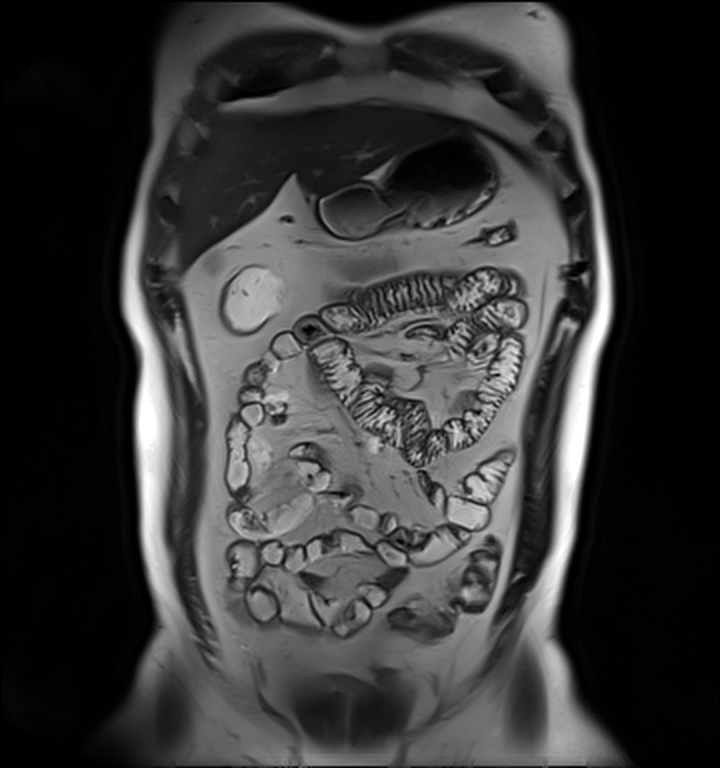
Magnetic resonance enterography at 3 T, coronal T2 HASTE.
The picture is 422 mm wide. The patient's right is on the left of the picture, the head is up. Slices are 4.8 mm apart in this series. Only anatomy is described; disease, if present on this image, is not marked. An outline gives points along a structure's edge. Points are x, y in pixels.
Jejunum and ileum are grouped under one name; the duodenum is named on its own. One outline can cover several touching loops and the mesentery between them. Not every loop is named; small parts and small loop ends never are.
The stomach is seen at outline (456, 132) (477, 138) (499, 170) (497, 195) (485, 209) (453, 225) (435, 229) (400, 225) (359, 241) (334, 239) (316, 221) (314, 204) (320, 194) (352, 182) (379, 184) (388, 166) (406, 152).
Small intestine, 3 separate parts: outline (480, 266) (491, 266) (498, 272) (511, 268) (527, 284) (527, 295) (521, 298) (527, 306) (527, 323) (521, 329) (501, 330) (502, 334) (517, 332) (523, 342) (521, 379) (517, 389) (505, 396) (503, 407) (493, 412) (489, 433) (445, 455) (438, 453) (425, 465) (402, 459) (393, 441) (384, 441) (381, 451) (374, 453) (368, 447) (372, 432) (358, 425) (352, 412) (324, 383) (320, 375) (324, 368) (310, 359) (308, 347) (291, 359) (282, 357) (277, 371) (267, 374) (261, 389) (264, 394) (287, 394) (285, 417) (276, 423) (266, 413) (253, 428) (271, 450) (271, 465) (249, 501) (236, 499) (226, 481) (224, 428) (230, 416) (240, 415) (238, 394) (246, 387) (244, 374) (250, 362) (262, 361) (274, 334) (291, 330) (300, 316) (317, 314) (322, 306) (333, 304) (336, 288) (369, 288) (414, 272) (473, 272), excluding the area inside outline (410, 308) (415, 308) (420, 314) (437, 310) (442, 318) (463, 318) (448, 325) (447, 329) (435, 317) (408, 321) (401, 326) (399, 333) (408, 340) (429, 340) (443, 346) (427, 358) (430, 366) (446, 358) (457, 360) (462, 356) (467, 358) (465, 363) (472, 370) (485, 366) (485, 373) (471, 388) (479, 407) (462, 411) (457, 419) (446, 419) (443, 427) (432, 429) (432, 420) (426, 415) (428, 408) (423, 401) (402, 399) (388, 389) (394, 377) (391, 367) (370, 363) (362, 371) (346, 340) (330, 335) (342, 330) (347, 334) (377, 328) (391, 320) (394, 314); outline (300, 442) (317, 448) (317, 463) (325, 466) (329, 474) (327, 491) (345, 490) (351, 501) (345, 507) (336, 507) (331, 501) (314, 505) (295, 529) (271, 538) (290, 546) (303, 546) (306, 540) (327, 536) (336, 528) (361, 534) (372, 548) (380, 540) (389, 540) (377, 529) (352, 523) (350, 512) (358, 504) (380, 516) (386, 512) (397, 514) (399, 525) (408, 530) (412, 526) (419, 526) (424, 532) (433, 530) (448, 518) (424, 497) (416, 477) (418, 470) (427, 472) (444, 492) (455, 496) (462, 491) (462, 478) (494, 452) (509, 448) (513, 450) (513, 461) (503, 472) (495, 499) (483, 504) (491, 515) (469, 545) (435, 567) (406, 563) (407, 573) (399, 587) (387, 596) (385, 607) (370, 609) (367, 619) (355, 631) (338, 633) (331, 625) (319, 629) (292, 625) (277, 613) (271, 621) (262, 623) (244, 609) (244, 592) (228, 583) (234, 574) (226, 561) (226, 548) (244, 539) (226, 519) (228, 504) (249, 506) (255, 519) (261, 520) (268, 510) (285, 506) (294, 496) (305, 494) (306, 484) (314, 478) (300, 469) (299, 455) (290, 455), excluding the area inside outline (364, 550) (375, 550) (379, 559) (391, 567) (378, 573) (373, 581) (358, 581) (355, 586) (357, 599) (347, 604) (343, 617) (336, 617) (340, 609) (338, 602) (320, 595) (326, 578) (300, 570) (309, 568) (322, 556); outline (368, 258) (387, 258) (391, 267) (373, 279) (360, 279) (336, 269) (340, 260) (349, 262).
The transverse colon lies in 2 separate regions: outline (246, 264) (261, 264) (275, 274) (283, 282) (285, 301) (281, 313) (253, 335) (230, 335) (218, 321) (218, 298) (228, 278); outline (508, 218) (513, 218) (517, 222) (517, 229) (519, 230) (517, 239) (497, 247) (486, 247) (485, 245) (470, 247) (469, 245) (462, 245) (468, 238) (477, 236) (482, 228) (497, 226) (502, 222) (507, 222).
The descending colon lies at outline (490, 532) (503, 544) (499, 571) (492, 571) (485, 565) (474, 565) (468, 559) (468, 554) (479, 548) (482, 538).
The sigmoid colon occupies outline (472, 564) (497, 572) (497, 589) (481, 613) (460, 613) (451, 635) (433, 645) (422, 645) (386, 625) (386, 612) (401, 606) (410, 594) (421, 594) (434, 608) (447, 606) (460, 585) (464, 568).